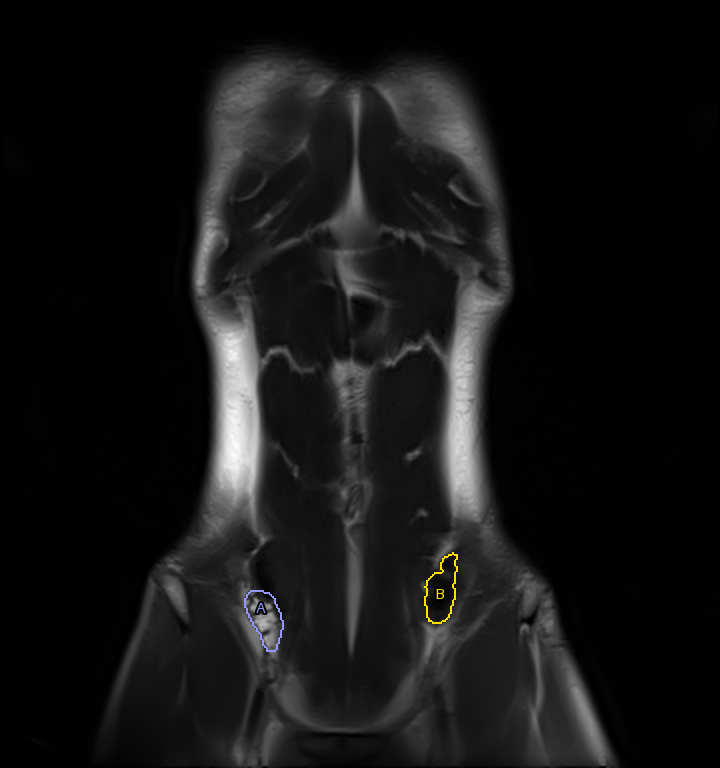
Bowel MRI (enterography), T2-weighted, coronal plane, with lettered outlines.
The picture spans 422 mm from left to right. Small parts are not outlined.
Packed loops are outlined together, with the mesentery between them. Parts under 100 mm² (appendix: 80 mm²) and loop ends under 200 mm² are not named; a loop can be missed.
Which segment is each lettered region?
A: small intestine
B: sigmoid colon